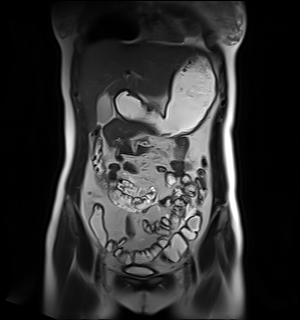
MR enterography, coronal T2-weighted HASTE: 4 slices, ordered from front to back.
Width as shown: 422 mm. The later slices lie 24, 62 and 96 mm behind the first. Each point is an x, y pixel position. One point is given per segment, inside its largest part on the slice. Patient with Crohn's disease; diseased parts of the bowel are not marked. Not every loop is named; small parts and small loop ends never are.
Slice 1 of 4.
Stomach (193, 91), jejunum/ileum (171, 181), transverse colon (102, 178), sigmoid colon (178, 245).
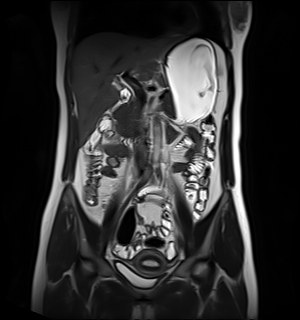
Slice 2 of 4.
Stomach (190, 67), duodenum (105, 123), jejunum/ileum (167, 224), cecum (91, 203), ascending colon (93, 155), transverse colon (207, 171), descending colon (208, 126), sigmoid colon (128, 225).
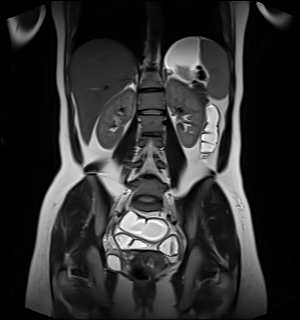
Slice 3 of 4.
Stomach (184, 54), descending colon (209, 139), sigmoid colon (154, 230), rectum (141, 273).
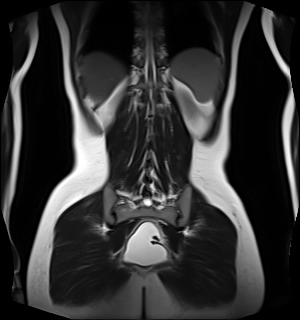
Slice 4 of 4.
Rectum (143, 248).
Course from stomach to rectum: stomach (slices 1, 2 and 3); duodenum (slice 2); jejunum/ileum (slices 1 and 2); cecum (slice 2); ascending colon (slice 2); transverse colon (slices 1 and 2); descending colon (slices 2 and 3); sigmoid colon (slices 1, 2 and 3); rectum (slices 3 and 4).